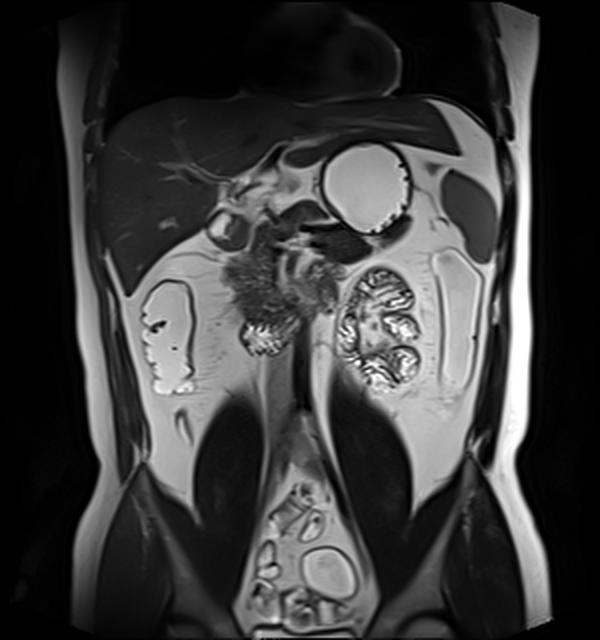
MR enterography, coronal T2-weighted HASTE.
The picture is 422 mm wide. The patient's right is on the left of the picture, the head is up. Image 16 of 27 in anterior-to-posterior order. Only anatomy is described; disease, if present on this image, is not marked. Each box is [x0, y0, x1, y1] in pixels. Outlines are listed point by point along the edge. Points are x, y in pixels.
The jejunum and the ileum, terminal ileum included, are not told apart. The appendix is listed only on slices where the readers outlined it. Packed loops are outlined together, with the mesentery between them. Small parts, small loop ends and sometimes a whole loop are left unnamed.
{"stomach": "box [206, 208, 249, 253]; box [318, 140, 413, 235]", "duodenum": "outline 318,258 333,260 345,270 335,305 318,313 311,321 304,321 295,332 291,343 279,355 248,355 238,341 240,324 246,318 275,320 297,310 304,288 308,285 308,268", "small bowel": "outline 268,538 275,542 277,563 281,566 281,575 273,582 275,589 305,586 312,594 328,602 345,604 351,610 345,621 313,633 290,633 279,625 266,623 255,607 244,607 248,584 254,577 256,552; outline 300,482 311,486 313,507 323,514 321,535 307,543 298,539 305,515 294,521 279,537 268,533 266,525 268,514 284,501 292,486; outline 374,266 389,268 407,282 415,296 413,307 407,311 421,328 419,337 413,342 421,354 421,367 409,381 400,383 389,393 372,391 362,381 360,372 348,367 336,351 336,326 344,304 358,278, not counting the area inside outline 368,298 383,306 379,314 381,327 397,342 389,349 369,353 360,349 358,304", "appendix": "outline 178,408 187,410 187,423 193,436 191,445 176,431 174,414", "ascending colon": "box [140, 278, 195, 395]", "descending colon": "box [428, 246, 483, 401]", "sigmoid colon": "box [300, 546, 359, 603]"}